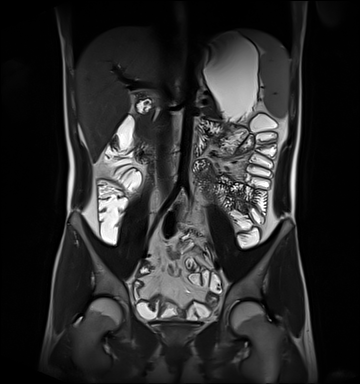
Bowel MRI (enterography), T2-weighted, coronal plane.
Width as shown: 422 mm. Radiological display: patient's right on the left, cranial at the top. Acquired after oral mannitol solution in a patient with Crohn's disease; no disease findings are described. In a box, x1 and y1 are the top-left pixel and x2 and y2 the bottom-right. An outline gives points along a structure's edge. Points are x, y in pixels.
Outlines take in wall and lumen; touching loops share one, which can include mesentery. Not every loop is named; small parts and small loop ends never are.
Seen on this image: the stomach to the left of the midline, the duodenum on both sides of the midline, the small intestine on both sides of the midline, the cecum to the right of the midline, the ascending colon to the right of the midline, the transverse colon on both sides of the midline and the sigmoid colon.
{"stomach": "box x1=201 y1=30 x2=259 y2=123", "duodenum": "box x1=134 y1=97 x2=152 y2=114; box x1=134 y1=137 x2=156 y2=166; box x1=169 y1=146 x2=179 y2=169; box x1=195 y1=117 x2=208 y2=137", "small intestine": "outline 142,259 152,265 153,273 137,278 144,284 140,290 136,291 138,295 138,300 133,298 134,293 132,284 133,280 136,278 138,264; outline 190,257 192,257 196,264 213,271 223,279 223,293 217,295 217,304 213,309 210,310 210,313 207,315 197,316 199,319 198,320 181,319 178,316 160,317 158,314 153,321 142,317 138,312 136,304 140,301 141,298 143,300 152,299 155,294 160,295 160,307 166,296 169,297 180,309 183,309 190,300 205,300 205,295 210,290 209,287 194,283 188,279 190,269 186,266 185,261; outline 209,120 227,124 241,124 254,136 261,131 274,131 278,134 279,141 274,155 270,188 266,198 269,218 264,224 258,225 255,223 246,230 240,230 232,217 220,205 212,194 197,188 195,175 192,171 192,165 196,159 194,150 198,143 198,139 206,134, not counting the area inside outline 211,138 216,140 221,150 231,155 242,155 247,148 252,144 250,154 244,164 245,174 241,178 240,182 228,173 222,171 207,157 201,156", "cecum": "box x1=99 y1=227 x2=118 y2=244", "ascending colon": "box x1=96 y1=177 x2=128 y2=228", "transverse colon": "box x1=103 y1=115 x2=142 y2=192; outline 260,111 268,113 273,118 276,119 280,124 280,127 276,131 261,130 254,135 248,129 247,122 253,115", "sigmoid colon": "box x1=163 y1=202 x2=181 y2=239; outline 188,228 191,230 191,239 203,251 203,244 205,242 209,245 212,257 215,262 213,266 210,266 206,263 193,248 187,252 178,253 176,251 174,243 175,238 183,235; box x1=236 y1=225 x2=262 y2=249"}